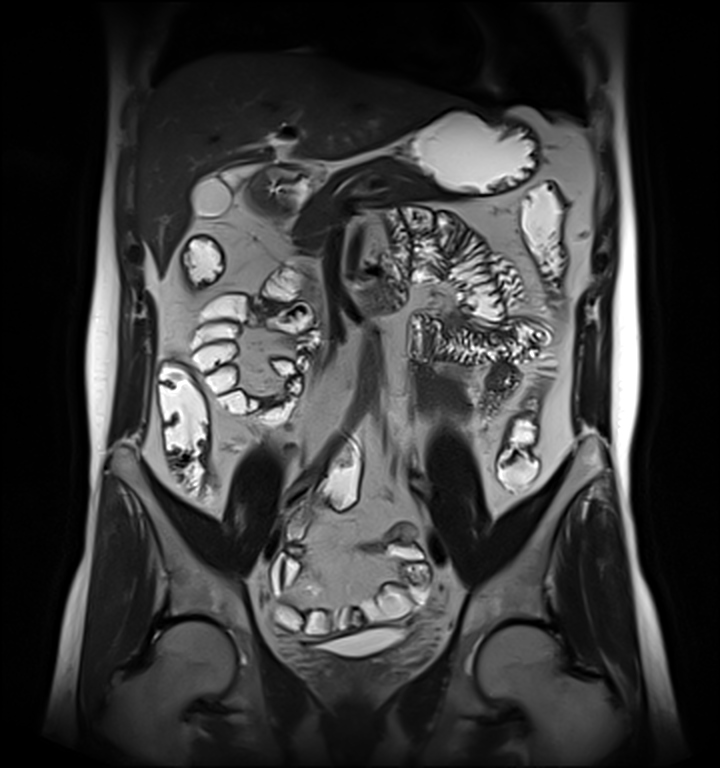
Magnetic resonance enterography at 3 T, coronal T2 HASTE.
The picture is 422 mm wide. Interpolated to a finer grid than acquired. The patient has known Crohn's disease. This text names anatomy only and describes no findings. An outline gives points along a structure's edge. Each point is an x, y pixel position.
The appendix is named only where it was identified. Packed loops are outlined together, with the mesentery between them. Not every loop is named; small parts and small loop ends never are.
Seen on this image: the stomach on both sides, the duodenum, the small bowel on both sides, the cecum on the right side, the ascending colon on the right side, the transverse colon on the right side, the descending colon on the left side and the sigmoid colon.
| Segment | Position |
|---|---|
| stomach | outline 274,164 295,164 307,170 315,191 301,209 289,215 264,217 250,209 246,186 254,172; outline 458,106 484,116 509,116 527,122 541,142 539,169 519,187 491,197 456,195 434,185 410,163 406,144 420,126 |
| duodenum | outline 404,204 419,204 431,210 431,217 414,217 409,229 418,236 431,236 441,259 435,262 437,273 433,281 410,281 407,301 399,309 374,315 364,307 360,292 384,277 382,260 390,235 388,210 |
| small bowel | outline 280,264 291,264 301,272 301,299 315,310 323,339 303,378 303,393 291,417 270,429 253,415 238,417 216,403 192,367 190,336 208,300 230,290 255,294 264,278, excluding the area inside outline 246,328 265,328 293,340 293,355 270,355 267,358 267,365 283,382 281,393 252,395 240,385 240,366 236,361 240,355 238,340; outline 300,506 307,506 313,519 303,538 305,553 301,573 281,594 284,602 300,610 335,610 371,598 386,580 399,580 395,559 364,553 358,546 362,542 379,540 392,524 400,520 409,520 417,526 417,541 433,572 429,601 401,621 372,625 353,633 308,637 301,633 286,633 276,627 272,621 276,598 268,585 268,568 284,545 286,520; outline 430,208 451,210 477,230 494,252 507,256 525,282 527,299 521,311 534,316 543,314 553,326 549,351 557,362 555,373 540,375 535,381 526,375 515,395 491,419 484,419 475,409 467,417 460,417 443,407 424,411 418,405 408,367 408,318 412,312 449,312 454,307 456,291 449,281 434,281 442,259 436,238 429,231 416,231 410,225 416,218 431,218, excluding the area inside outline 478,366 487,368 487,371 483,376 481,391 477,399 472,401 462,379 462,372 |
| cecum | outline 192,454 201,456 207,464 209,483 213,486 213,497 207,501 188,497 166,463 167,460 170,464 187,464 192,461 |
| ascending colon | outline 170,354 181,356 193,368 211,412 209,455 192,453 187,463 170,463 162,449 156,370; outline 182,264 205,264 213,268 213,277 219,279 201,291 190,291 182,277 |
| transverse colon | outline 200,232 211,234 225,252 225,271 221,277 214,277 214,268 205,263 182,263 180,267 180,252 186,240 |
| descending colon | outline 546,374 553,376 553,381 543,398 539,439 533,448 533,453 541,460 541,471 527,487 508,491 494,475 494,458 502,432 506,420 520,409 528,388; outline 540,180 557,182 569,200 563,230 569,252 569,265 563,280 567,317 563,321 556,317 548,303 546,290 522,243 518,227 520,200 526,190 |
| sigmoid colon | outline 350,436 357,438 363,448 365,469 359,501 351,509 338,513 314,499 314,488 324,475 330,458 |